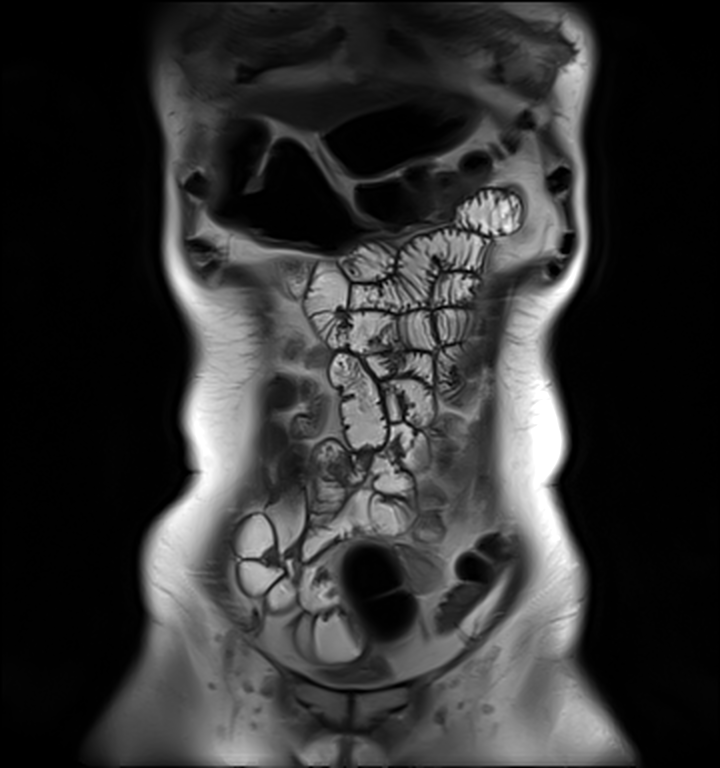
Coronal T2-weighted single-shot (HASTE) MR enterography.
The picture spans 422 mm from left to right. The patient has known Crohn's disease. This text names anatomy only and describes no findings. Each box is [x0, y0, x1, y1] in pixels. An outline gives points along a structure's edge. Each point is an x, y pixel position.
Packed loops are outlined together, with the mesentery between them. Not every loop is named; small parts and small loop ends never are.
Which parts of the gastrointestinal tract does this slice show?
This slice shows the stomach, the jejunum/ileum on both sides of the midline, the transverse colon on both sides of the midline and the sigmoid colon.
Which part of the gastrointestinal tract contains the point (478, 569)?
Sigmoid colon.
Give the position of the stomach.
Box [322, 92, 483, 177].
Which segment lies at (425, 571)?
Jejunum/ileum.
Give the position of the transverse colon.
Outline 238,120 265,122 272,142 276,138 301,142 352,206 352,192 360,182 399,176 416,162 455,170 464,154 485,152 490,142 504,132 517,134 519,143 513,153 493,166 489,181 469,184 449,221 407,235 372,235 341,255 318,255 264,247 212,221 206,198 214,142 226,126.